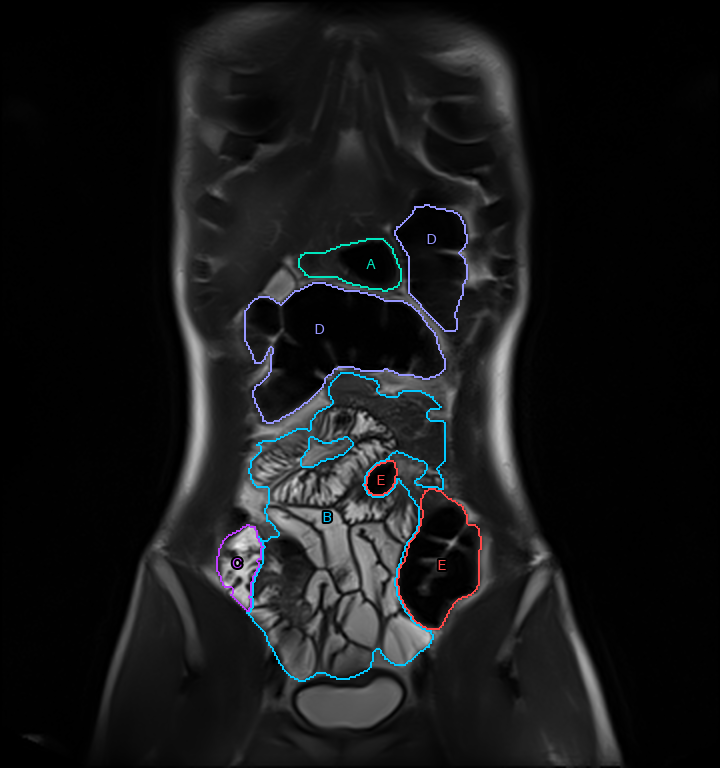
Coronal T2-weighted MRI of the abdomen and pelvis (MR enterography), with regions outlined and lettered.
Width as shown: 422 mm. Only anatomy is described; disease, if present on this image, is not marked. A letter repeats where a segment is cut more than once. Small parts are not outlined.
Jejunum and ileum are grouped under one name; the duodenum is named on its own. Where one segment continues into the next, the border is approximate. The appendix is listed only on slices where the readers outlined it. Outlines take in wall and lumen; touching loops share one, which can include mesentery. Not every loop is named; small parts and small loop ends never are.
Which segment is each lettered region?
A: stomach
B: small intestine
C: cecum
D: transverse colon
E: sigmoid colon